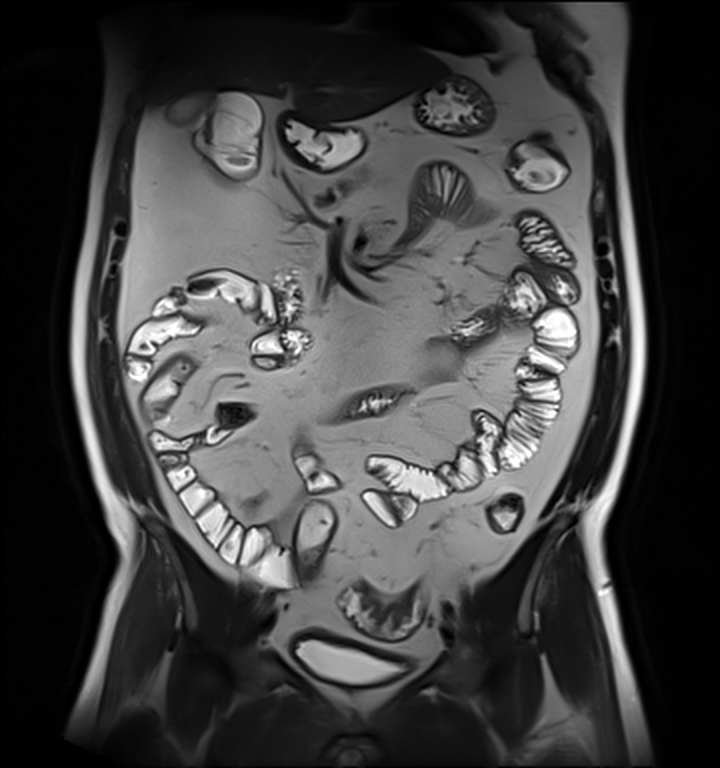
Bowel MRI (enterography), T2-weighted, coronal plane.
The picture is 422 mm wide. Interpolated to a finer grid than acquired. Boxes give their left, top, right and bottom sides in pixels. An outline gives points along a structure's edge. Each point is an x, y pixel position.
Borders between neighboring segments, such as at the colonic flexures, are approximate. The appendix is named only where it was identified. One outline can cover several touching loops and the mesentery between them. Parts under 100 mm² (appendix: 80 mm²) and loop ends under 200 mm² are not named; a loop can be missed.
This slice shows the stomach on both sides of the midline, the duodenum on the patient's left, the jejunum/ileum on both sides of the midline, the transverse colon on both sides of the midline and the sigmoid colon on both sides of the midline.
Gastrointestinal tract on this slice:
- Stomach: box left=272, top=108, right=369, bottom=173; box left=412, top=74, right=495, bottom=137
- Duodenum: outline (428, 160) (443, 162) (443, 207) (419, 239) (401, 251) (392, 251) (392, 244) (406, 229) (406, 190) (410, 176)
- Jejunum/ileum: outline (224, 266) (272, 286) (278, 270) (297, 270) (303, 311) (291, 323) (313, 330) (313, 347) (301, 361) (279, 371) (256, 369) (250, 363) (248, 342) (266, 328) (254, 325) (239, 305) (221, 295) (190, 299) (183, 311) (205, 316) (207, 325) (193, 337) (170, 337) (169, 343) (155, 352) (153, 369) (157, 370) (170, 354) (180, 350) (199, 358) (201, 367) (193, 372) (167, 419) (157, 423) (140, 421) (136, 398) (148, 382) (138, 383) (126, 371) (122, 354) (128, 336) (150, 317) (150, 306) (160, 296) (169, 294) (170, 286) (179, 286) (200, 270); outline (218, 400) (245, 400) (259, 412) (259, 417) (221, 445) (192, 449) (189, 459) (197, 468) (199, 479) (217, 488) (219, 499) (244, 526) (271, 526) (273, 543) (291, 550) (295, 569) (305, 582) (303, 587) (270, 587) (228, 565) (186, 515) (146, 443) (146, 434) (152, 428) (178, 440) (190, 432) (205, 430) (204, 424) (210, 421) (212, 406); outline (302, 428) (307, 430) (317, 451) (323, 454) (325, 463) (321, 467) (341, 480) (339, 489) (321, 493) (304, 491) (304, 484) (290, 461) (290, 442); outline (400, 380) (411, 382) (417, 393) (404, 397) (389, 413) (330, 423) (325, 427) (320, 425) (322, 414) (345, 402) (348, 396) (384, 382); outline (520, 208) (539, 208) (577, 258) (573, 271) (581, 284) (581, 299) (571, 311) (579, 320) (579, 349) (563, 372) (561, 409) (543, 430) (541, 449) (529, 463) (506, 471) (501, 477) (490, 477) (473, 491) (452, 493) (431, 503) (424, 501) (409, 521) (386, 527) (360, 497) (364, 488) (388, 489) (364, 471) (368, 454) (399, 454) (408, 462) (433, 468) (442, 460) (455, 458) (456, 446) (472, 435) (468, 412) (474, 406) (483, 406) (488, 414) (493, 412) (503, 420) (514, 407) (512, 398) (520, 395) (514, 385) (518, 379) (514, 368) (518, 358) (528, 355) (534, 330) (527, 323) (510, 319) (505, 329) (498, 329) (493, 337) (467, 351) (460, 351) (442, 337) (450, 326) (474, 310) (493, 304) (518, 264) (530, 267) (532, 262) (524, 250) (516, 247) (520, 232) (510, 221); outline (446, 162) (471, 174) (477, 195) (501, 210) (501, 217) (495, 223) (479, 231) (458, 231) (453, 223) (436, 217) (444, 207)
- Transverse colon: box left=190, top=92, right=265, bottom=183; box left=504, top=130, right=571, bottom=193
- Sigmoid colon: box left=290, top=496, right=341, bottom=585; box left=334, top=580, right=433, bottom=645; box left=482, top=492, right=525, bottom=535